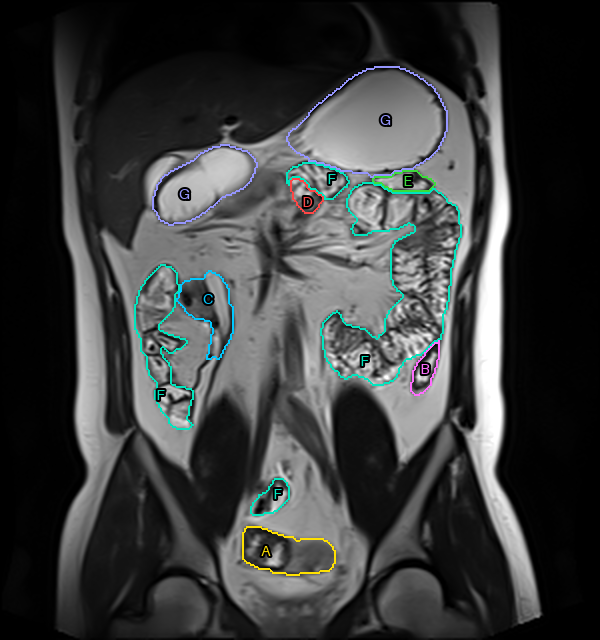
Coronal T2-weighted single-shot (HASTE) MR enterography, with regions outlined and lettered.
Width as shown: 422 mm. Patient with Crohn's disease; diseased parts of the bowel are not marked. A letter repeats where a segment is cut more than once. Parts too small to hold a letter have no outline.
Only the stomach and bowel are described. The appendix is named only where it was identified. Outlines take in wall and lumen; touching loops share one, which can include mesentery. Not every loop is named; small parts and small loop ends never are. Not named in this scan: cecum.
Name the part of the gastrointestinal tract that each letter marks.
A: sigmoid colon
B: descending colon
C: ascending colon
D: duodenum
E: transverse colon
F: small intestine
G: stomach